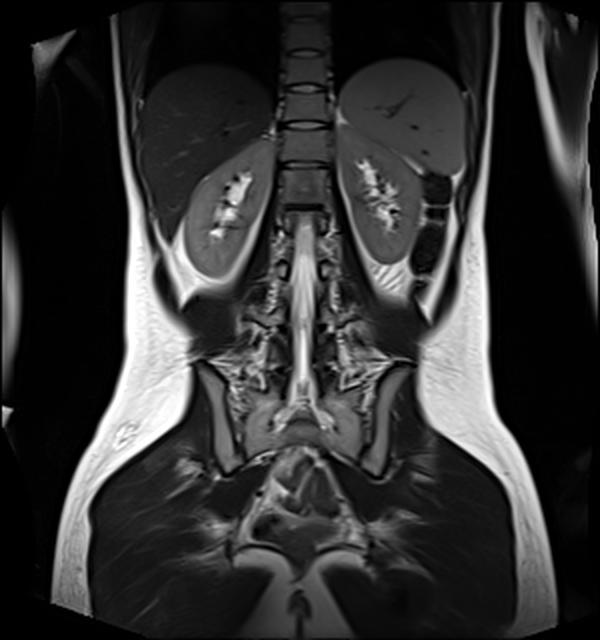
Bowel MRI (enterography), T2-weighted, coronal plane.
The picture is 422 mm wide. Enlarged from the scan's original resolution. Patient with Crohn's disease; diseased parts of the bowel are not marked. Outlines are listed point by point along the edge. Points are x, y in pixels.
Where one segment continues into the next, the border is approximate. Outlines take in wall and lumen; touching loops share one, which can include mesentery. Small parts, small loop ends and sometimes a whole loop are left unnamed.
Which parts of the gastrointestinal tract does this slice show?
Seen on this image: the small intestine on the left side, the descending colon on the left side, the sigmoid colon and the rectum.
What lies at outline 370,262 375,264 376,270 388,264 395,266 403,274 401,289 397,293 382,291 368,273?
Small intestine.
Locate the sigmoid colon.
Outline 306,454 313,456 314,468 321,466 325,470 333,486 333,495 339,504 339,513 335,517 322,517 317,513 298,517 276,501 276,494 282,491 276,485 276,478 283,476 287,480 292,464.
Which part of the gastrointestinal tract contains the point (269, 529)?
Rectum.
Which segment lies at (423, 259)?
Descending colon.